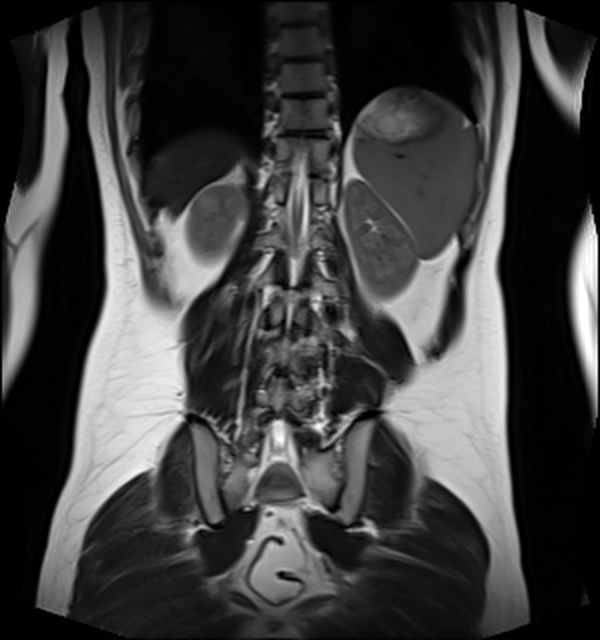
Coronal T2-weighted single-shot (HASTE) MR enterography.
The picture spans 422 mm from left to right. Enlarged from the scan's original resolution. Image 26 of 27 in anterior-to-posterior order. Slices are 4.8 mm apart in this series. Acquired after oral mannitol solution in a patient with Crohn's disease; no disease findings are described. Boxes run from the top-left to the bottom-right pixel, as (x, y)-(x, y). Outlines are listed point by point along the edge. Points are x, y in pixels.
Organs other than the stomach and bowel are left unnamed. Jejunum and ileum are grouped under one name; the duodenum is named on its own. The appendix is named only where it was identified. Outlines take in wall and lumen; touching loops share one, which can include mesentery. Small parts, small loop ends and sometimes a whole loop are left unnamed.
Seen on this image: the stomach to the left of the midline and the rectum.
Stomach: box (358, 100)-(409, 135).
Rectum: box (246, 536)-(305, 607).